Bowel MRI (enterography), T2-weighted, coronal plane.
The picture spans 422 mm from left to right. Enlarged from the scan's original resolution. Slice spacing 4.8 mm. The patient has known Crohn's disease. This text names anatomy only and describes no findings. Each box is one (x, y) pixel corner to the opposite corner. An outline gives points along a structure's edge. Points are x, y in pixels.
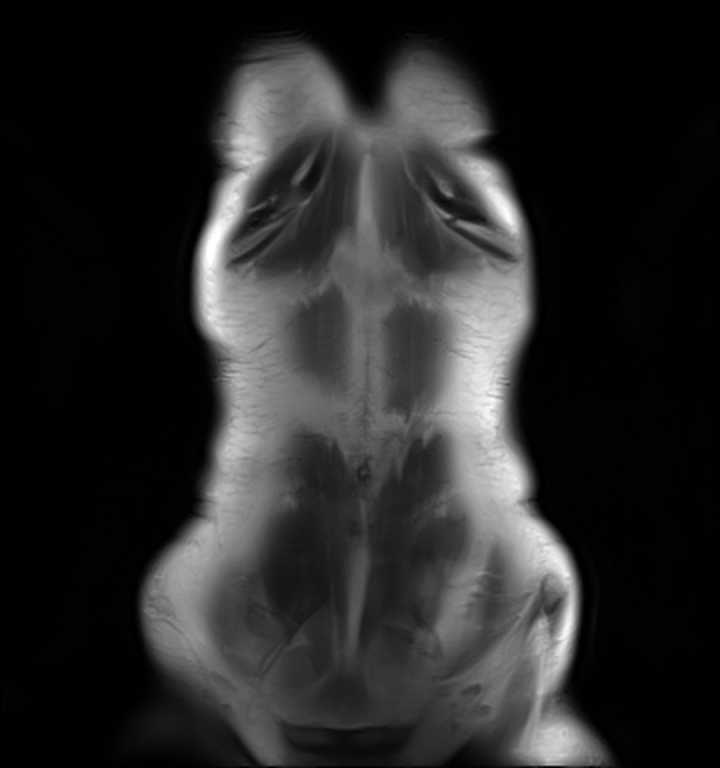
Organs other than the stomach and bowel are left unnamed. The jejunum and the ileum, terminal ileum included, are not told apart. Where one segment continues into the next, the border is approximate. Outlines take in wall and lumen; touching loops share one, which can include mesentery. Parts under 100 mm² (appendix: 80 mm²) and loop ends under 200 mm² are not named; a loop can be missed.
None of the segments from stomach to rectum is seen here.